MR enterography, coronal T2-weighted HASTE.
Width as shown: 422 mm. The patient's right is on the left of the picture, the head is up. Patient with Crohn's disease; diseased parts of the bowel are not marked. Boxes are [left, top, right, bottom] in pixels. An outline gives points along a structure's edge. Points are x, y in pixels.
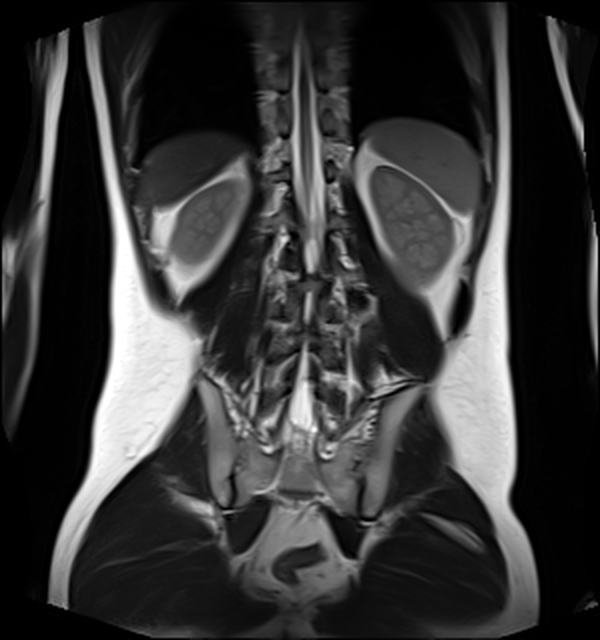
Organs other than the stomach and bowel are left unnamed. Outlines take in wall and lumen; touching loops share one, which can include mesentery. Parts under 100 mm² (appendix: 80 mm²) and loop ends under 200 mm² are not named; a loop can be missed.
Rectum: outline 312,540 321,542 327,550 327,559 313,567 300,567 297,570 297,577 305,582 303,585 286,585 270,577 270,564 278,554 300,544 309,544.